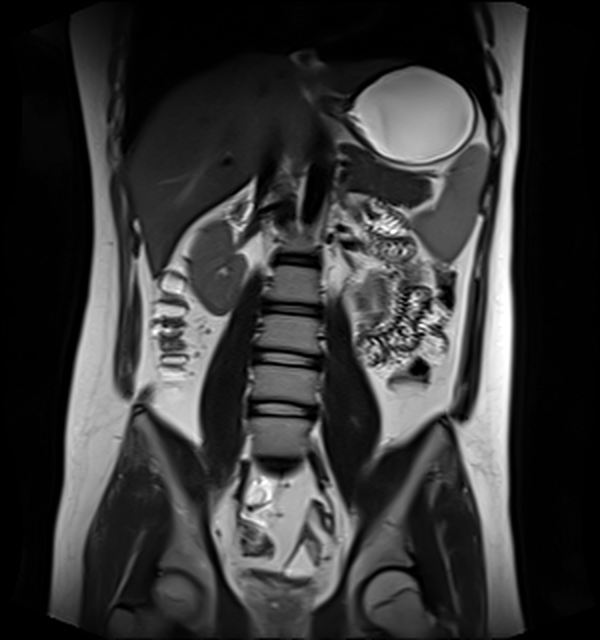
MR enterography, coronal T2-weighted HASTE.
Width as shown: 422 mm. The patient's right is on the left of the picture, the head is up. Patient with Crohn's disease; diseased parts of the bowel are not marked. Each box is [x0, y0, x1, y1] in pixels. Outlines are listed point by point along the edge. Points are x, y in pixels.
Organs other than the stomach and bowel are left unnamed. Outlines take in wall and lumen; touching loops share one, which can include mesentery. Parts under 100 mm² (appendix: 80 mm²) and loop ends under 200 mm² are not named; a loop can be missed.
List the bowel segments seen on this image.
This slice shows the stomach on the patient's left, the duodenum on the patient's right, the jejunum/ileum on both sides of the midline, the ascending colon on the patient's right, the descending colon on the patient's left and the sigmoid colon.
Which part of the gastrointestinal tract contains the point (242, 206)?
Duodenum.
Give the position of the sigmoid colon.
Box [240, 534, 275, 559]; box [284, 524, 321, 579]; outline 312,500 319,500 333,512 333,535 328,535 322,529 318,516 310,511.
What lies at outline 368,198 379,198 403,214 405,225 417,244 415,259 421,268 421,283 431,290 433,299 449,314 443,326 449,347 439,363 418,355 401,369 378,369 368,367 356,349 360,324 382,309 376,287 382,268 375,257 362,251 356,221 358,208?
Jejunum/ileum.
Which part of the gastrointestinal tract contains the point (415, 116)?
Stomach.
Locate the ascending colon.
Box [150, 262, 189, 383].